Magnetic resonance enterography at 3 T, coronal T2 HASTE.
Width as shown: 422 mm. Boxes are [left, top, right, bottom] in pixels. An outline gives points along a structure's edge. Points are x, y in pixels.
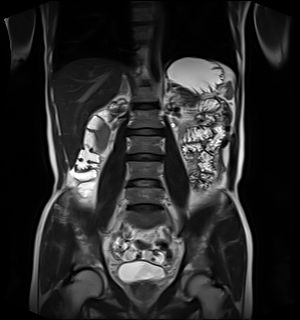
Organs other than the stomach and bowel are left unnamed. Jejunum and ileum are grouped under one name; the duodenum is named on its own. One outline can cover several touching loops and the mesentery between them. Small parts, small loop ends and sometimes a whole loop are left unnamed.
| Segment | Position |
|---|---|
| stomach | box [165, 56, 224, 95] |
| duodenum | outline 119,98 123,99 123,102 110,112 107,109 107,106 113,100 |
| jejunum/ileum | outline 132,231 134,232 132,241 139,250 158,250 163,255 163,261 160,264 153,264 143,260 124,262 113,256 111,252 111,243 115,237 127,236; box [178, 96, 227, 191] |
| ascending colon | outline 105,108 110,113 110,121 105,123 96,132 96,147 100,156 100,162 96,169 97,176 95,178 95,184 90,194 86,198 83,198 78,193 75,179 68,172 76,158 78,151 82,146 84,129 88,120 95,113 |
| descending colon | outline 228,137 229,137 229,142 226,145 223,151 223,155 221,158 225,169 221,174 220,180 213,184 213,181 216,178 217,175 218,160 221,154 221,149 225,142 225,140; outline 216,96 220,96 225,101 224,102 227,103 231,111 231,120 229,124 230,128 228,132 226,131 226,124 223,113 225,103 220,101 |
| sigmoid colon | box [135, 240, 151, 250]; outline 158,239 166,241 172,252 172,259 169,262 166,261 165,256 158,249 158,247 155,245 155,241 |